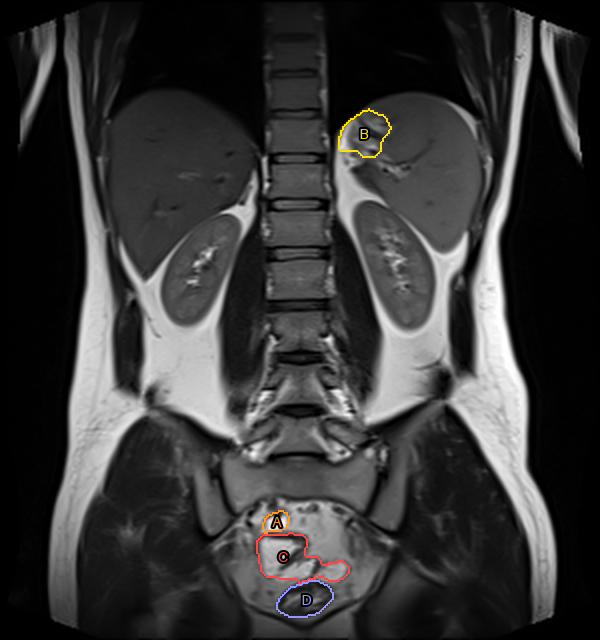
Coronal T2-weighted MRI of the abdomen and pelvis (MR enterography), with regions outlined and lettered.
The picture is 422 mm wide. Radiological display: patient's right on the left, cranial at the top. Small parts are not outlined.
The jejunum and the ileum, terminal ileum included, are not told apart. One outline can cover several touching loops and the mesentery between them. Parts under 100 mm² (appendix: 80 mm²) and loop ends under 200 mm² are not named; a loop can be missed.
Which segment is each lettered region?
A: small bowel
B: stomach
C: sigmoid colon
D: rectum